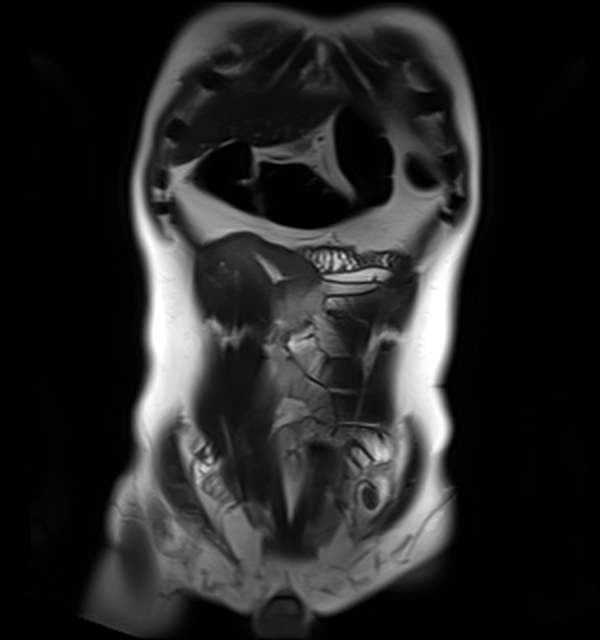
Coronal T2-weighted single-shot (HASTE) MR enterography.
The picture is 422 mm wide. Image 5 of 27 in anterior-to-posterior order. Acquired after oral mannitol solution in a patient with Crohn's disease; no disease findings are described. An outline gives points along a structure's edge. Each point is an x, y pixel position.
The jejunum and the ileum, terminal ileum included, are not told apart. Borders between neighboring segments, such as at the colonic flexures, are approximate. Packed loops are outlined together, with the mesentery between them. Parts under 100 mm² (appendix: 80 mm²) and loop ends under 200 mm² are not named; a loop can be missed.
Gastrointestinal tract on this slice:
- Small intestine: outline 200,438 215,442 221,448 217,471 237,507 210,497 194,479 192,446; outline 244,234 294,252 302,246 324,244 353,246 360,254 370,250 393,250 401,256 401,261 393,275 367,296 365,305 349,318 345,327 336,329 322,311 322,300 330,291 330,284 325,281 320,281 305,295 284,299 281,305 270,301 270,286 288,278 282,277 257,251 240,245 238,238; outline 306,320 315,324 315,337 329,352 319,379 312,379 309,373 300,369 282,345 282,334 299,330; outline 376,436 391,438 391,457 377,467 368,467 359,477 344,477 342,448 350,440
- Transverse colon: outline 346,106 359,108 379,122 383,135 393,148 393,195 381,207 333,227 296,229 234,209 202,193 186,179 192,166 212,148 232,140 243,140 251,148 254,170 264,160 276,164 305,164 330,186 349,194 352,188 336,163 332,131 338,112
- Descending colon: outline 410,150 419,152 435,168 435,173 439,176 439,187 433,193 420,193 406,181 402,162
- Sigmoid colon: outline 316,442 327,444 335,456 339,477 333,483 322,481 318,468 308,457 312,444; outline 380,468 387,468 393,480 391,501 377,516 369,533 356,539 352,525 352,514 356,507 354,488 360,480 373,476